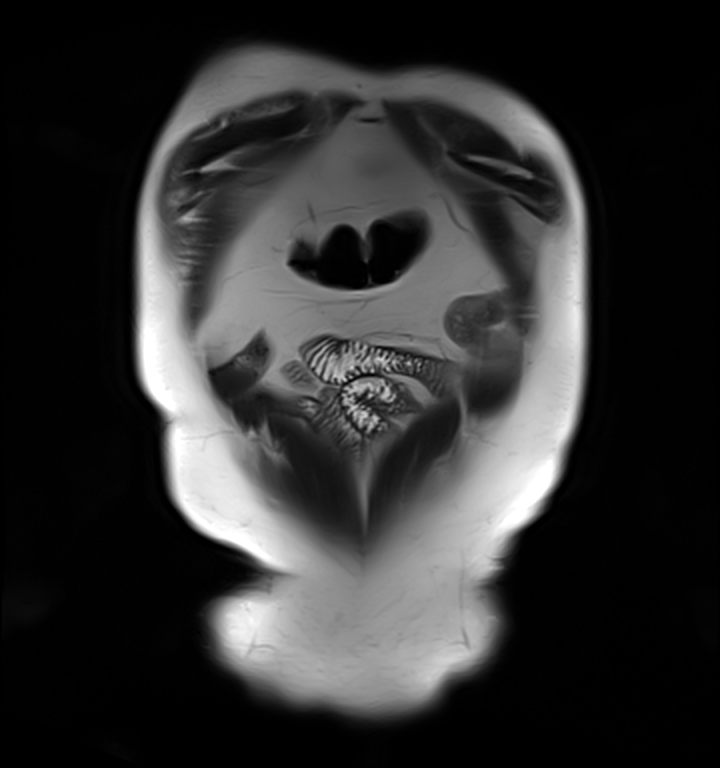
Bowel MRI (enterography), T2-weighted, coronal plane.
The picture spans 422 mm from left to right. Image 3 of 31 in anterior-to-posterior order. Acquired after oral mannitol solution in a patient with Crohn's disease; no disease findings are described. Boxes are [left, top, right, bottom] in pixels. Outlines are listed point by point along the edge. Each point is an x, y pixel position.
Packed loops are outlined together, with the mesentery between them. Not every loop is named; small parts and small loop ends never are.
This slice shows the small intestine (jejunum and ileum) on both sides of the midline and the transverse colon on both sides of the midline.
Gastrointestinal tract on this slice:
- Small intestine (jejunum and ileum): box [234, 338, 265, 369]; outline 318,336 343,336 434,360 459,360 459,377 447,393 436,395 425,379 418,381 388,369 383,377 392,384 403,382 419,409 408,411 404,407 387,420 379,435 364,437 361,455 352,461 349,453 342,455 338,451 327,431 318,433 314,429 300,405 302,398 317,400 322,390 335,394 338,388 313,371 311,391 302,391 297,383 284,379 286,366 298,357 300,348; box [444, 294, 499, 351]
- Transverse colon: box [284, 208, 435, 293]